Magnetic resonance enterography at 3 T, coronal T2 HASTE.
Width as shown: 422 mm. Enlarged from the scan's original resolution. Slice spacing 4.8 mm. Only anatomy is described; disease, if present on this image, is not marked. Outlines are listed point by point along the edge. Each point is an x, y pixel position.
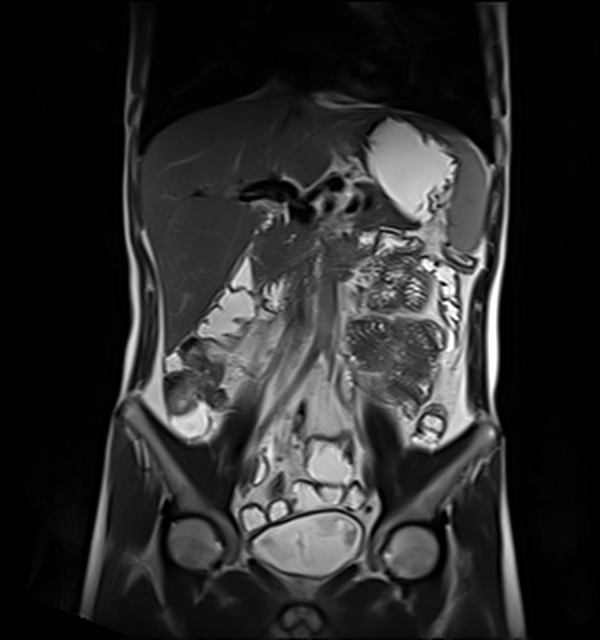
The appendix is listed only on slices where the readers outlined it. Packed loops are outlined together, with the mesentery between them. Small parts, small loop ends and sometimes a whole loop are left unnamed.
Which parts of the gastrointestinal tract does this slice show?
The slice passes through the stomach on the left side, the duodenum on both sides, the small intestine on both sides, the cecum on the right side, the ascending colon on the right side, the transverse colon on the left side, the descending colon on the left side and the sigmoid colon on the left side.
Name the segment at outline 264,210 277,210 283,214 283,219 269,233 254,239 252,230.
Duodenum.
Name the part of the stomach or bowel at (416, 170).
Stomach.
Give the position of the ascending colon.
Outline 244,256 249,256 253,262 257,319 247,324 245,335 231,349 190,337.
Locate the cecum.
Outline 172,350 177,350 181,354 183,367 177,371 170,371 164,379 160,373 162,358.